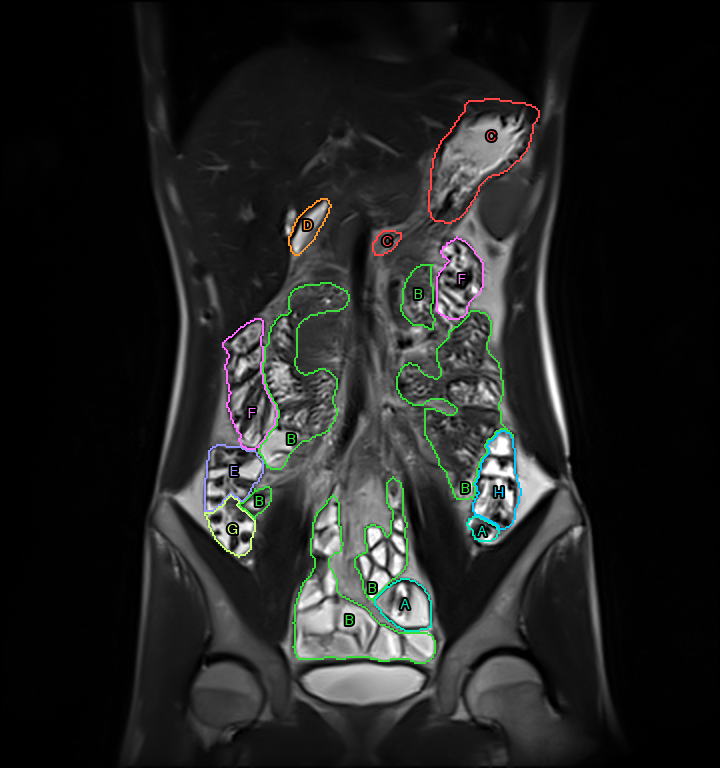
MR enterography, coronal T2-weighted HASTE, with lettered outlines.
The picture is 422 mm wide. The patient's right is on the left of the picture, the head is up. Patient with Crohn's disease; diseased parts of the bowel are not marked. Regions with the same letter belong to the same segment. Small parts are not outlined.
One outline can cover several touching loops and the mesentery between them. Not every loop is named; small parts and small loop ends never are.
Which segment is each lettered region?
A: sigmoid colon
B: small intestine
C: stomach
D: duodenum
E: ascending colon
F: transverse colon
G: cecum
H: descending colon